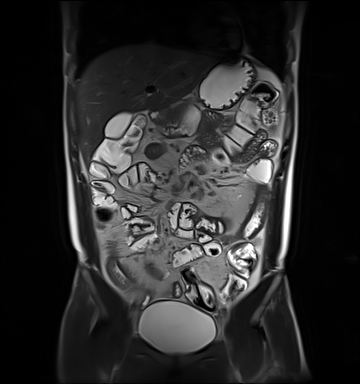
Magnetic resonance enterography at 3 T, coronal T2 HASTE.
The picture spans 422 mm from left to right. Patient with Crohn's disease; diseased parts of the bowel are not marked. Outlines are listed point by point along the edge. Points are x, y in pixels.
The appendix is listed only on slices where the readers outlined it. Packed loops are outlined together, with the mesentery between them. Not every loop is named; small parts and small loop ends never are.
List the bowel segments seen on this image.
This slice shows the stomach on both sides, the small intestine (jejunum and ileum) on both sides, the ascending colon on the right side, the transverse colon on both sides, the descending colon on the left side and the sigmoid colon.
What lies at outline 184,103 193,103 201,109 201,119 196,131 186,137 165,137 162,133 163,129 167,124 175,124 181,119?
Stomach.
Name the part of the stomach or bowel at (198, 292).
Sigmoid colon.
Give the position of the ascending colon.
Outline 97,208 109,210 111,212 110,219 106,222 99,221 95,212.
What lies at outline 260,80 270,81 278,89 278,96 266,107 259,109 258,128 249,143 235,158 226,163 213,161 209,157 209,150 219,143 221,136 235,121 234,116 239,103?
Transverse colon.
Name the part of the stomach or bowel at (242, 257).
Descending colon.